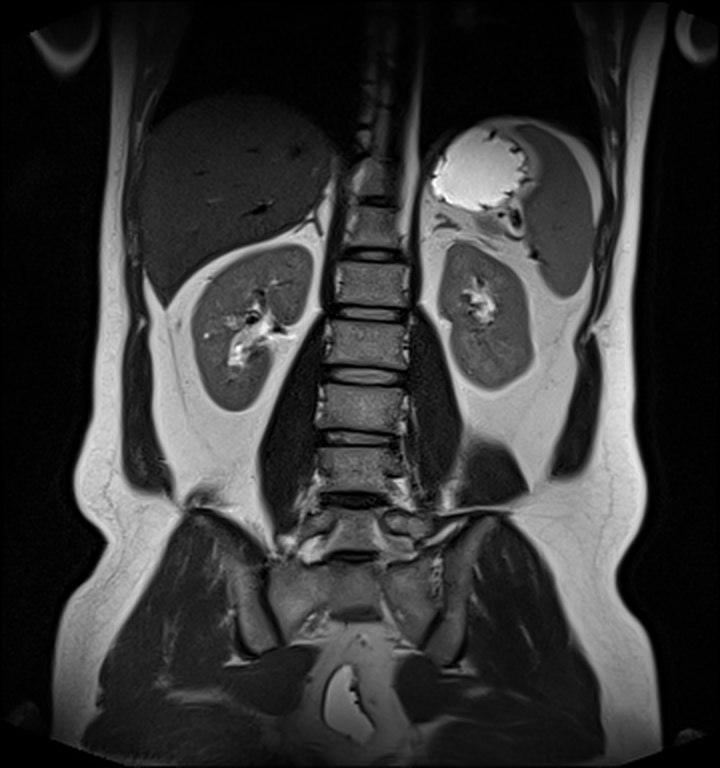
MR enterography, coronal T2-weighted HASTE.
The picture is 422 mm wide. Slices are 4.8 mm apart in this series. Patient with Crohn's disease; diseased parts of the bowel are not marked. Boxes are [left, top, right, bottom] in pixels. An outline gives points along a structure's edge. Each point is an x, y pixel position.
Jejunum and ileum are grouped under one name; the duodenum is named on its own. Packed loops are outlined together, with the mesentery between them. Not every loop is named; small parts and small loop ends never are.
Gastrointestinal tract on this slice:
- Stomach: box [428, 124, 529, 213]
- Rectum: box [322, 674, 375, 743]